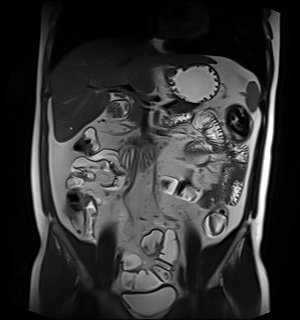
Magnetic resonance enterography at 3 T, coronal T2 HASTE.
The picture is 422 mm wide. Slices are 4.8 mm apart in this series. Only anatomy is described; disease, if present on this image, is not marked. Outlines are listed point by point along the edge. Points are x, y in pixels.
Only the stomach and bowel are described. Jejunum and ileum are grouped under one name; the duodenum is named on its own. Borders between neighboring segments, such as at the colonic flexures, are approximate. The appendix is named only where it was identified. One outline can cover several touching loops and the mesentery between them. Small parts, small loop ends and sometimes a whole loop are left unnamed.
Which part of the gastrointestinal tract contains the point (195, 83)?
Stomach.
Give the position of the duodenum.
Outline 120,98 125,98 130,103 130,109 128,113 122,117 121,116 120,109 111,102 113,100; outline 155,143 158,143 162,147 157,157 149,165 133,171 125,169 121,162 122,150 130,147 138,150 144,150; outline 171,113 183,113 183,114 178,124 172,127 165,127 163,126 161,121 162,117 167,116.
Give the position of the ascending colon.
Outline 96,138 97,138 99,142 100,148 95,153 89,155 83,152 73,150 73,145 78,140 82,143 85,143 92,141.
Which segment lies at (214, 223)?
Sigmoid colon.
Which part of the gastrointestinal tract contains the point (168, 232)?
Jejunum/ileum.
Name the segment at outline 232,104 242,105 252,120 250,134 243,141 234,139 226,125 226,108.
Descending colon.
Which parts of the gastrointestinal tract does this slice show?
Seen on this image: the stomach on both sides of the midline, the duodenum on both sides of the midline, the jejunum/ileum on both sides of the midline, the cecum to the right of the midline, the ascending colon to the right of the midline, the transverse colon to the right of the midline, the descending colon to the left of the midline and the sigmoid colon.